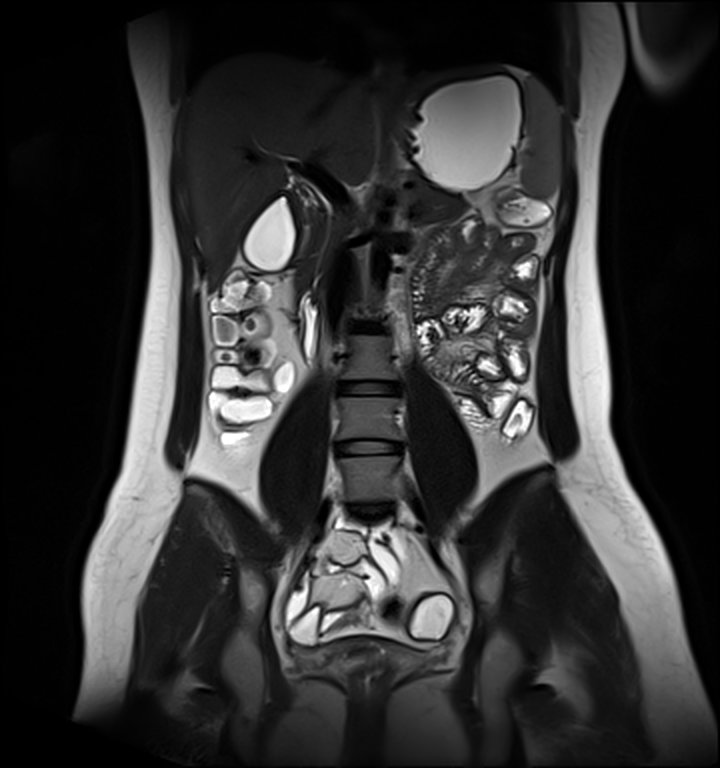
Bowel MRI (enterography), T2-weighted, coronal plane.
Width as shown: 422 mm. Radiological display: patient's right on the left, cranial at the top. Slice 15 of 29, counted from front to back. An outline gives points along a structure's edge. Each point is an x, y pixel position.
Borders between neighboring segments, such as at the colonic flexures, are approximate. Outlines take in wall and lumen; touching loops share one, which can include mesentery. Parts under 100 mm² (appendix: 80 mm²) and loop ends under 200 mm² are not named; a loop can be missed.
The stomach lies in 2 separate regions: outline 284,192 307,221 289,267 277,273 262,273 242,259 240,240 256,212 270,198; outline 490,72 509,72 523,88 525,123 515,161 495,183 481,191 444,191 426,181 410,163 406,128 414,117 416,104 430,90 452,80.
The duodenum appears in 2 parts: outline 296,182 307,182 319,194 325,206 321,215 308,219 298,209 290,194 286,193; outline 314,280 323,325 317,361 308,367 298,349 292,302 296,288.
The small bowel appears in 2 parts: outline 336,520 341,520 348,528 389,524 403,548 399,583 390,587 375,604 381,622 379,631 336,639 319,647 302,647 284,631 282,606 304,568 313,566 315,572 311,601 326,608 349,606 364,589 362,582 349,573 326,575 320,569 324,558 349,564 366,553 362,536 351,529 336,529; outline 472,210 506,232 531,232 537,238 533,251 539,256 535,327 527,340 529,377 519,388 521,397 511,404 503,421 498,419 485,429 472,427 460,415 450,388 426,369 412,335 410,309 410,274 424,236 432,228 461,220.
The ascending colon lies at outline 214,294 239,314 237,329 241,341 237,351 241,369 265,374 275,402 273,413 251,426 245,447 235,453 220,445 206,407 212,367 208,302.
The transverse colon occupies outline 236,266 271,282 271,299 263,304 273,326 269,337 277,348 277,361 291,360 297,370 293,387 283,395 272,393 265,373 246,371 240,365 240,314 216,295 224,276.
The descending colon lies in 2 separate regions: outline 504,186 519,188 528,196 549,204 549,219 531,229 504,225 496,217 492,203 492,194; outline 518,398 525,398 533,406 533,421 521,439 506,445 502,441 500,426.
Sigmoid colon: outline 434,590 447,592 459,610 445,639 437,643 412,641 399,625 388,625 380,617 380,602 386,596 399,596 407,610 422,592.
The rectum lies at outline 374,664 385,664 391,670 391,677 371,697 362,697 352,689 348,676 358,668.